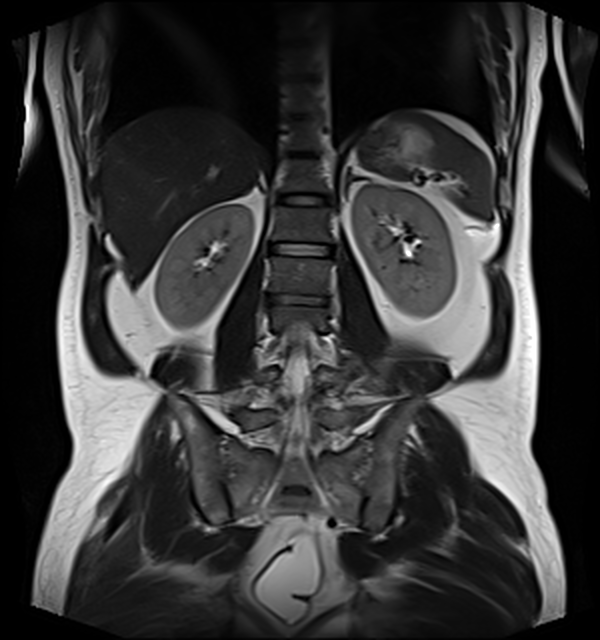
MR enterography, coronal T2-weighted HASTE.
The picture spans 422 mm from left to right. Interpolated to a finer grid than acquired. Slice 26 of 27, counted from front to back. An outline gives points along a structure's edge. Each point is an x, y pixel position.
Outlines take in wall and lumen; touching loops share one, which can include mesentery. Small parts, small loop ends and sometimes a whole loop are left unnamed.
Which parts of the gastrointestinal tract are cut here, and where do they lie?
Seen on this image: the descending colon to the left of the midline and the rectum.
The descending colon lies at outline 464,218 477,218 488,226 497,226 497,229 485,239 474,241 464,235.
Rectum: outline 298,528 307,528 317,534 325,577 319,593 311,600 309,615 297,625 284,625 252,597 250,582.